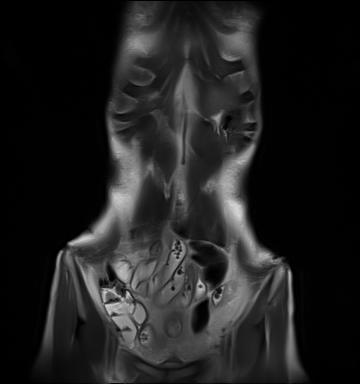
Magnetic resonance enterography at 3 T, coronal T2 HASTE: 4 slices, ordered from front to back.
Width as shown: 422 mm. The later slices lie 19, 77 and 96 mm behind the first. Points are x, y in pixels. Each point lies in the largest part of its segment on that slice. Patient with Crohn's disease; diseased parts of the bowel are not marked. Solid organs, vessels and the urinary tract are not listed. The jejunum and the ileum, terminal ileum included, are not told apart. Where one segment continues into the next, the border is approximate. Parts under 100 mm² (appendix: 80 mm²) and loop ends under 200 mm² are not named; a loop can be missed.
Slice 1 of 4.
Stomach (205, 129), small intestine (jejunum and ileum) (121, 271), cecum (129, 316), ascending colon (110, 296), sigmoid colon (214, 262).
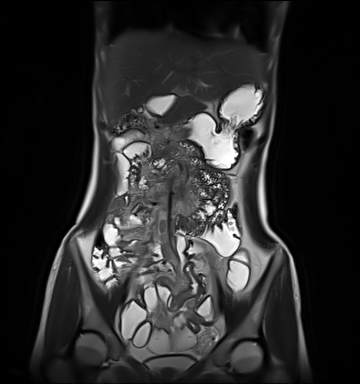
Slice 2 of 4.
Stomach (243, 105), duodenum (153, 102), small intestine (jejunum and ileum) (210, 209), cecum (130, 316), ascending colon (100, 258), transverse colon (225, 243), descending colon (248, 135), sigmoid colon (238, 276).
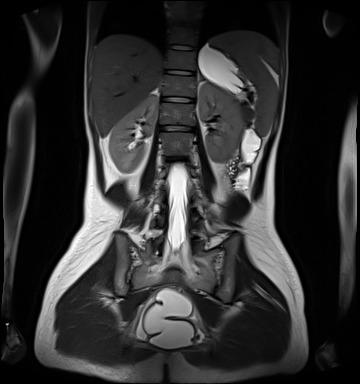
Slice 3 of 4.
Stomach (214, 65), small intestine (jejunum and ileum) (233, 165), descending colon (251, 143), sigmoid colon (166, 294), rectum (166, 326).
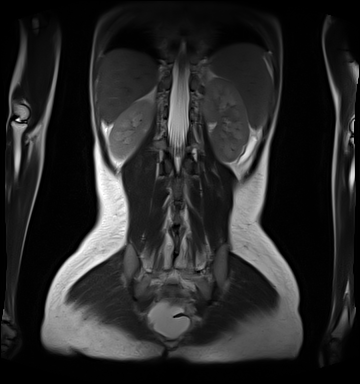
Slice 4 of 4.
Descending colon (252, 142), rectum (168, 319).
Course from stomach to rectum: stomach (slices 1, 2 and 3); duodenum (slice 2); small intestine (jejunum and ileum) (slices 1, 2 and 3); cecum (slices 1 and 2); ascending colon (slices 1 and 2); transverse colon (slice 2); descending colon (slices 2, 3 and 4); sigmoid colon (slices 1, 2 and 3); rectum (slices 3 and 4).